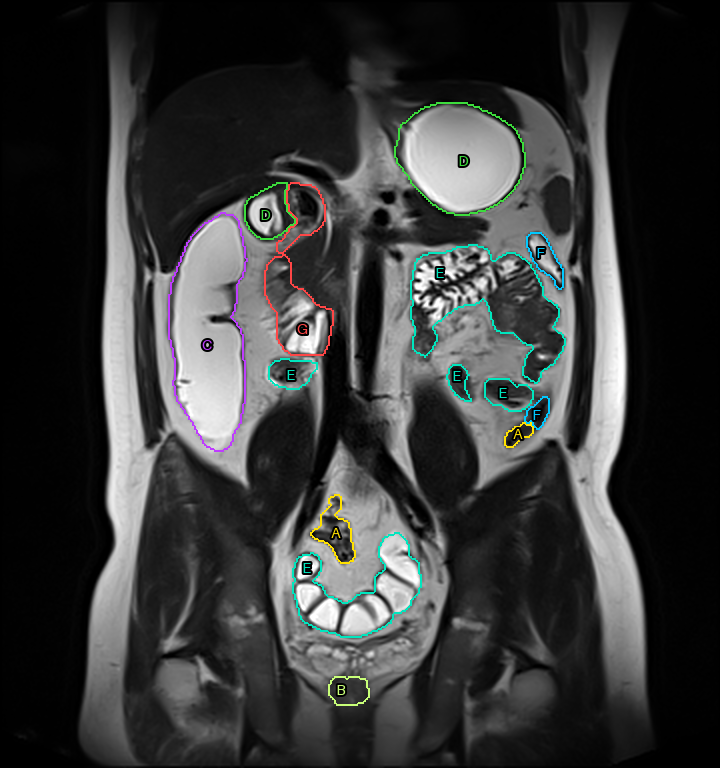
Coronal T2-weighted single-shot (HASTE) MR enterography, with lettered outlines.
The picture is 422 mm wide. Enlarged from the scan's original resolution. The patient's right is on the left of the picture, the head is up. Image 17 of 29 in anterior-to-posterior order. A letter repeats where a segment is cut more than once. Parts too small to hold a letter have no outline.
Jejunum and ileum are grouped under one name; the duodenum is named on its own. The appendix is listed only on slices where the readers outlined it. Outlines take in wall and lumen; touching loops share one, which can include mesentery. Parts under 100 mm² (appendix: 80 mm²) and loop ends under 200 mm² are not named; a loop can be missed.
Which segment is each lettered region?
A: sigmoid colon
B: rectum
C: ascending colon
D: stomach
E: jejunum/ileum
F: descending colon
G: duodenum